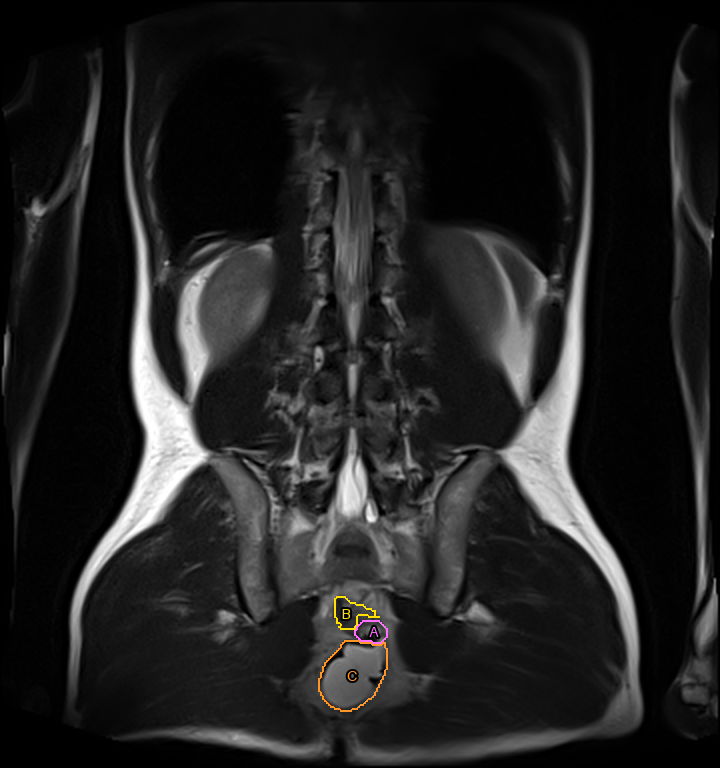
MR enterography, coronal T2-weighted HASTE, with regions outlined and lettered.
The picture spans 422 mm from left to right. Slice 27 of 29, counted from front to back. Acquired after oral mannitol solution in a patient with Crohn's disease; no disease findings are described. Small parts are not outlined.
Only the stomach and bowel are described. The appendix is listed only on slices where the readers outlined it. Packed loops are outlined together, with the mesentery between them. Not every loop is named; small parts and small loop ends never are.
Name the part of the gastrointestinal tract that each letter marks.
A: sigmoid colon
B: small intestine (jejunum and ileum)
C: rectum